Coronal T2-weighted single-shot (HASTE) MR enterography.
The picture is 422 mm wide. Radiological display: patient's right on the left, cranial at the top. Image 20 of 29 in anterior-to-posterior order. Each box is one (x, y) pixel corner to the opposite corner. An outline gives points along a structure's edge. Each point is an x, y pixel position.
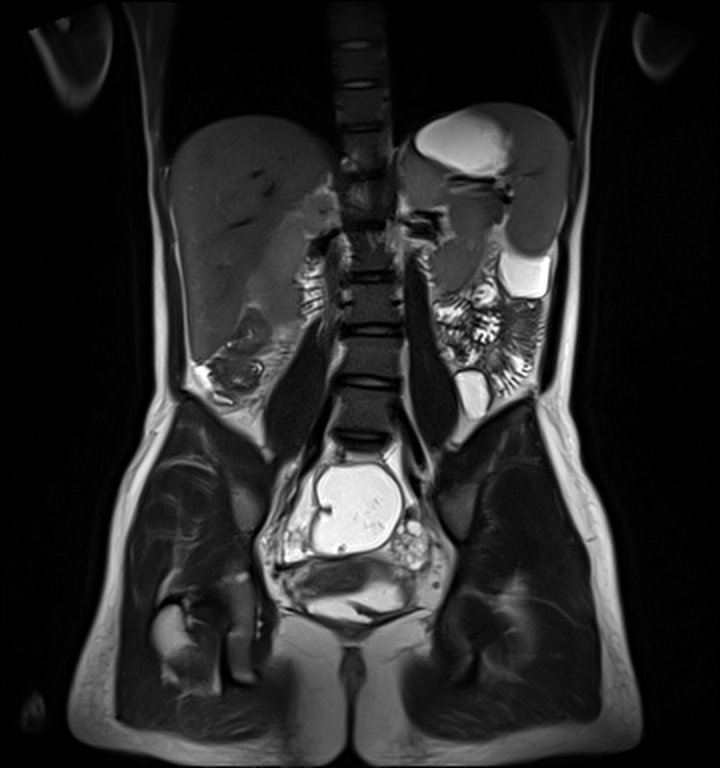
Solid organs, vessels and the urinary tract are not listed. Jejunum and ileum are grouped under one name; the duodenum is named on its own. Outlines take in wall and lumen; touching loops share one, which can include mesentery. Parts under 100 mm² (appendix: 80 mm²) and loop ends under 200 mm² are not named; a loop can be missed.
The slice passes through the stomach to the left of the midline, the duodenum to the right of the midline, the jejunum/ileum on both sides of the midline, the ascending colon to the right of the midline, the descending colon to the left of the midline, the sigmoid colon and the rectum.
The stomach is seen at box (412, 108) to (513, 181).
The duodenum lies at box (296, 258) to (325, 319).
The jejunum/ileum appears in 2 parts: outline 310,468 317,472 317,479 311,484 315,511 311,514 309,527 304,525 303,529 288,531 284,518 294,507 304,485 300,480; outline 488,266 493,266 493,277 508,300 541,304 541,337 531,371 523,383 507,393 498,391 496,380 487,369 452,365 442,357 432,315 436,298 473,286.
The ascending colon occupies outline 248,308 259,312 267,326 267,339 253,356 263,366 263,389 257,395 246,395 243,405 218,405 194,377 194,366 218,355.
The descending colon lies in 2 separate regions: box (454, 366) to (493, 419); box (496, 250) to (551, 299).
The sigmoid colon occupies outline 336,462 379,462 401,484 405,507 393,537 383,547 376,549 376,536 359,527 308,537 310,520 316,511 312,486 322,468.
Rectum, 2 separate parts: outline 366,560 381,562 407,588 409,601 405,607 378,615 365,625 336,623 306,613 304,600 310,596 357,588 364,579 362,564; box (310, 528) to (377, 559).